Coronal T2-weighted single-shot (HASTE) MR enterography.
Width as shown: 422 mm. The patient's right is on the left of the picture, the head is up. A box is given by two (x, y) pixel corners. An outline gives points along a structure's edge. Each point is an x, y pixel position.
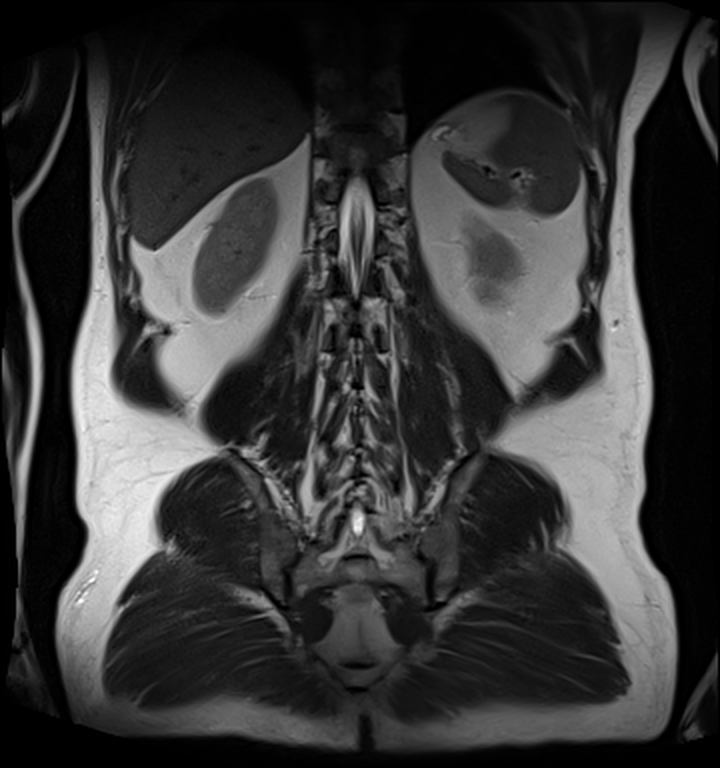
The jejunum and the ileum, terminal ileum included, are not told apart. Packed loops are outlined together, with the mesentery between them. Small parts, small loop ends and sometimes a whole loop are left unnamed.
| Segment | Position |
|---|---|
| stomach | box (430, 120)-(457, 141) |